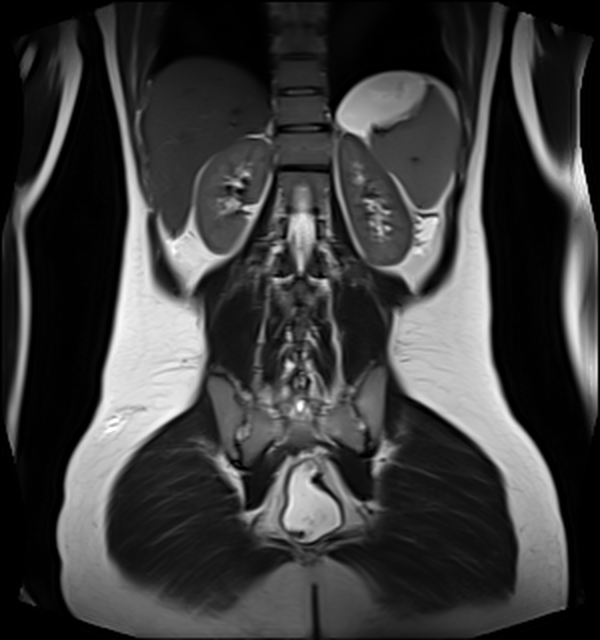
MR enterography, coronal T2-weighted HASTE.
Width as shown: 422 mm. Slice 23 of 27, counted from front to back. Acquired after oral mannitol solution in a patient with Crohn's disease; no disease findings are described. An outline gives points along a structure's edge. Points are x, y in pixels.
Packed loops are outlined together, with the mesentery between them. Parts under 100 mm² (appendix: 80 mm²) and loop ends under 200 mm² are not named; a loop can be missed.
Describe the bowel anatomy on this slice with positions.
The slice passes through the stomach to the left of the midline, the ascending colon to the right of the midline, the descending colon to the left of the midline and the rectum.
The stomach occupies outline 386,70 411,70 421,74 427,80 427,93 421,105 409,119 391,127 374,127 365,135 342,129 336,123 336,108 344,94 360,80.
The ascending colon is seen at outline 186,234 191,234 197,244 195,265 180,263 172,253 172,248.
The descending colon occupies outline 418,212 439,216 437,231 429,247 421,255 412,253 412,222 414,214.
The rectum lies at outline 306,458 319,464 323,481 341,500 345,512 345,521 337,531 311,545 298,543 278,523 278,514 284,503 282,484 286,470.